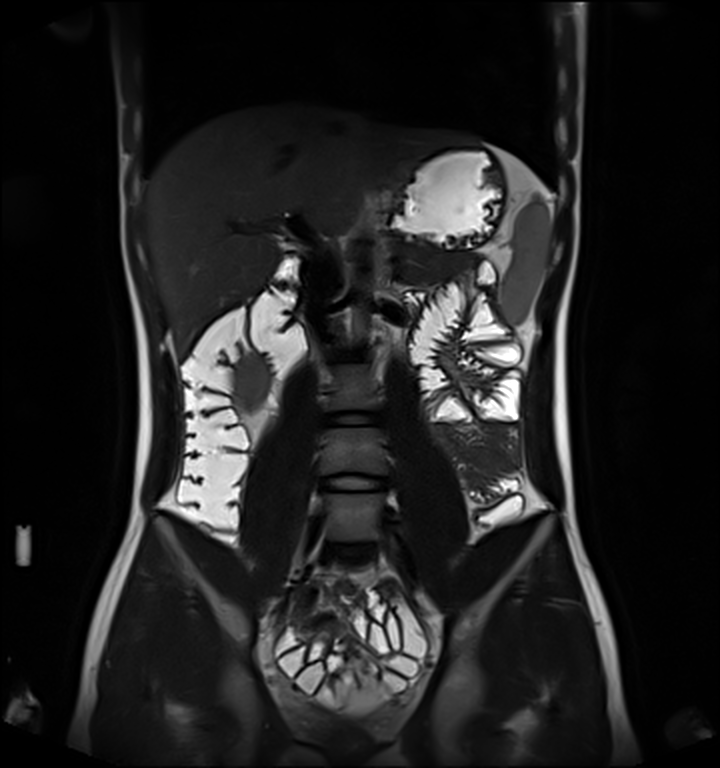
MR enterography, coronal T2-weighted HASTE.
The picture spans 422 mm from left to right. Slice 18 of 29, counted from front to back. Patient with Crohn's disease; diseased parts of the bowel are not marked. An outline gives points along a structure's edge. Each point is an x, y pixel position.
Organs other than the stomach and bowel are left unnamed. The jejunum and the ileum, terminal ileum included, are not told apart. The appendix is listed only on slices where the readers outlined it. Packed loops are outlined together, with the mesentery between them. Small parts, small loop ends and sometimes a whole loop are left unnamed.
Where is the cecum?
Outline 228,510 237,512 241,518 241,529 233,543 204,535 192,523 200,514 219,516.
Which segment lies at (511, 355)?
Small intestine (jejunum and ileum).
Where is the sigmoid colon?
Outline 490,506 505,510 507,521 493,527 476,525 472,519 474,510.
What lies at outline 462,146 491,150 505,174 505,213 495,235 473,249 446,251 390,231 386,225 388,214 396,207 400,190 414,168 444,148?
Stomach.
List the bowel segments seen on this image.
This slice shows the stomach on the left side, the duodenum on the right side, the small intestine (jejunum and ileum) on both sides, the cecum on the right side, the ascending colon on the right side, the descending colon on the left side, the sigmoid colon on the left side and the rectum.